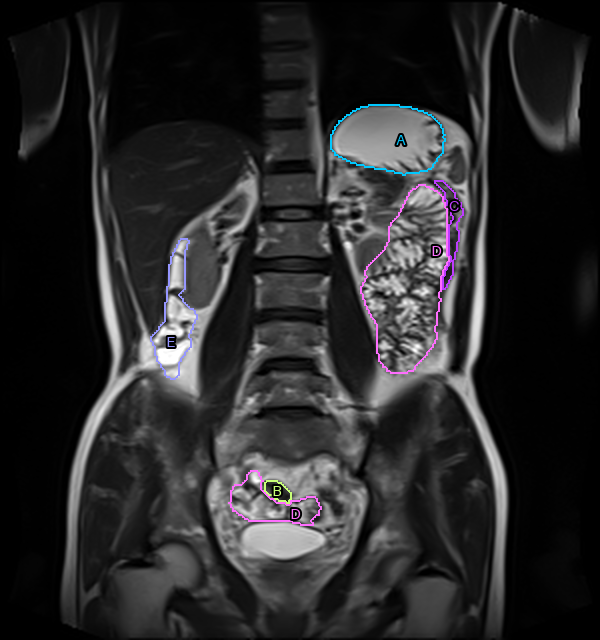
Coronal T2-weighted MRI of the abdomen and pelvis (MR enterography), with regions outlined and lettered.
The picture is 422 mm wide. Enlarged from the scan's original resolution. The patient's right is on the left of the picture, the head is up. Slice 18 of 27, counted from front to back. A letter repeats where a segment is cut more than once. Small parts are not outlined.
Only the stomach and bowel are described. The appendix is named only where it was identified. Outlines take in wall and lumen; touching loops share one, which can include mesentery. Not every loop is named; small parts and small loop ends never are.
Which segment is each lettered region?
A: stomach
B: sigmoid colon
C: descending colon
D: small intestine
E: ascending colon